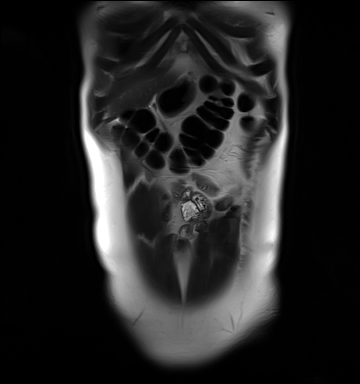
Magnetic resonance enterography at 3 T, coronal T2 HASTE: 5 slices, ordered from front to back.
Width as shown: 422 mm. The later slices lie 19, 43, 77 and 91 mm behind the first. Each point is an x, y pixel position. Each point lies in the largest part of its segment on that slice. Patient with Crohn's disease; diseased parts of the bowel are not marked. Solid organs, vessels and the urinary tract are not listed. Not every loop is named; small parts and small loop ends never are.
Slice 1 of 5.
Stomach (172, 100), small intestine (jejunum and ileum) (187, 204), transverse colon (201, 134).
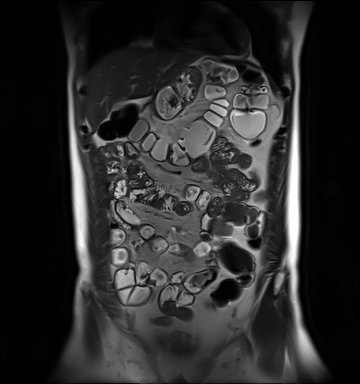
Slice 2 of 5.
Stomach (170, 100), small intestine (jejunum and ileum) (122, 276), cecum (119, 257), ascending colon (117, 237), transverse colon (247, 118), descending colon (253, 230), sigmoid colon (239, 261).
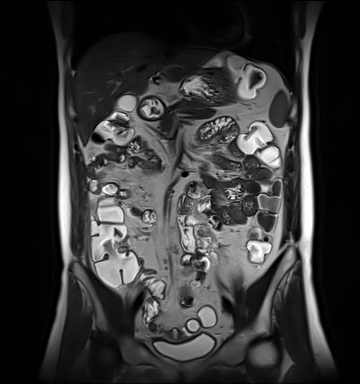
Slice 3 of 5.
Stomach (214, 85), duodenum (209, 129), small intestine (jejunum and ileum) (189, 234), cecum (121, 268), ascending colon (107, 229), transverse colon (116, 128), descending colon (259, 247), sigmoid colon (207, 315).
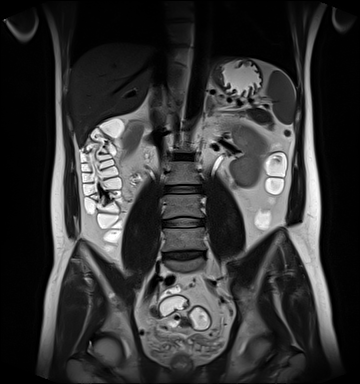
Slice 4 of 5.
Stomach (239, 78), small intestine (jejunum and ileum) (176, 305), ascending colon (102, 185), descending colon (275, 166), sigmoid colon (199, 319), rectum (181, 363).
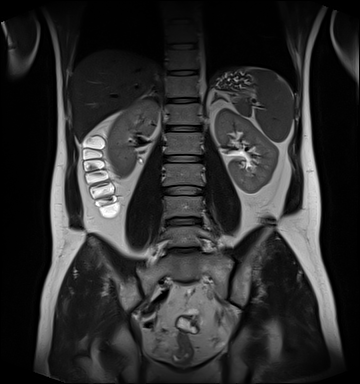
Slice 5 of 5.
Stomach (240, 79), ascending colon (102, 189), sigmoid colon (194, 314), rectum (185, 325).
Summary: stomach on slices 1, 2, 3, 4 and 5; duodenum on slice 3; small intestine (jejunum and ileum) on slices 1, 2, 3 and 4; cecum on slices 2 and 3; ascending colon on slices 2, 3, 4 and 5; transverse colon on slices 1, 2 and 3; descending colon on slices 2, 3 and 4; sigmoid colon on slices 2, 3, 4 and 5; rectum on slices 4 and 5.